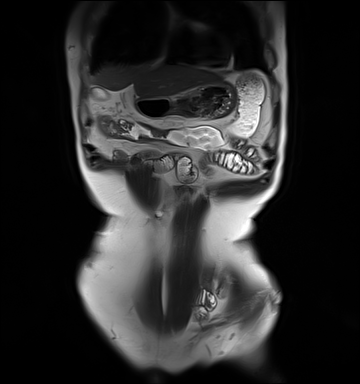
Coronal T2-weighted single-shot (HASTE) MR enterography.
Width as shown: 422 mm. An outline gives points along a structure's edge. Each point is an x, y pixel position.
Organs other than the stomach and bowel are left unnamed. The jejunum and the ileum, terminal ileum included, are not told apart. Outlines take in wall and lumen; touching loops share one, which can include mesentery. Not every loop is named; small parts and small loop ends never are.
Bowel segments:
- Stomach: outline (214, 82) (230, 82) (237, 93) (236, 107) (219, 119) (186, 118) (185, 116) (177, 116) (176, 114) (164, 115) (156, 119) (146, 118) (135, 109) (135, 101) (139, 97) (170, 97)
- Small bowel: outline (115, 150) (123, 151) (128, 156) (127, 161) (115, 161) (113, 157) (113, 152); outline (145, 149) (158, 149) (162, 155) (174, 152) (187, 153) (191, 158) (191, 163) (197, 168) (197, 179) (191, 183) (181, 182) (175, 176) (174, 165) (170, 170) (164, 172) (154, 172) (150, 167) (144, 167) (142, 165) (142, 160) (133, 165) (131, 158) (135, 154) (134, 153); outline (202, 288) (212, 293) (216, 298) (216, 303) (213, 311) (210, 311) (204, 318) (198, 319) (195, 316) (197, 306) (195, 300); outline (234, 139) (246, 141) (247, 143) (244, 148) (253, 145) (258, 151) (258, 161) (253, 163) (258, 171) (254, 174) (239, 174) (237, 172) (231, 172) (222, 165) (218, 165) (216, 161) (211, 161) (205, 163) (212, 171) (210, 173) (202, 173) (200, 171) (200, 162) (213, 151) (237, 151) (242, 154) (242, 148) (236, 149) (233, 147)
- Transverse colon: outline (104, 114) (109, 114) (113, 120) (125, 119) (130, 122) (145, 122) (161, 129) (212, 125) (220, 130) (234, 149) (213, 150) (204, 153) (189, 145) (175, 146) (162, 141) (136, 142) (122, 138) (111, 138) (101, 133) (98, 127) (98, 116); outline (246, 72) (255, 73) (264, 80) (266, 85) (266, 97) (261, 107) (257, 130) (249, 139) (236, 136) (224, 128) (224, 126) (232, 119) (236, 118) (239, 95) (234, 87) (235, 82) (239, 76)
- Sigmoid colon: outline (223, 275) (226, 278) (226, 284) (222, 289) (221, 296) (218, 297) (216, 295) (215, 281) (218, 279) (218, 277)